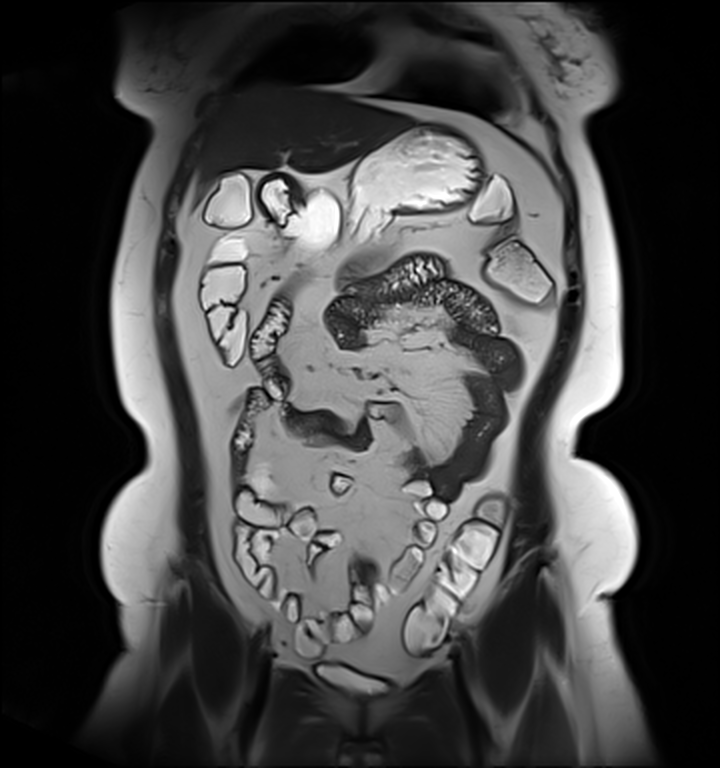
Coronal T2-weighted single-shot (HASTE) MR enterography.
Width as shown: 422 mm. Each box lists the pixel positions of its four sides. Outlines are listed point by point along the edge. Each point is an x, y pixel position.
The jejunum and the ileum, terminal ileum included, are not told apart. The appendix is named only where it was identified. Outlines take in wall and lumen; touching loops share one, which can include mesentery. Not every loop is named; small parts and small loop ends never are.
This slice shows the stomach on both sides of the midline, the small bowel on both sides of the midline, the transverse colon on both sides of the midline, the descending colon on the patient's left and the sigmoid colon.
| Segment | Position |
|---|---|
| stomach | outline (432, 120) (465, 130) (479, 142) (487, 160) (485, 183) (459, 209) (439, 215) (396, 215) (383, 231) (363, 237) (348, 233) (342, 225) (339, 239) (321, 251) (274, 235) (276, 226) (268, 225) (260, 215) (254, 188) (262, 174) (270, 170) (291, 174) (304, 196) (312, 186) (327, 188) (339, 200) (343, 214) (348, 197) (346, 180) (364, 152) (381, 146) (402, 130) |
| small bowel | outline (380, 246) (397, 246) (400, 254) (412, 248) (437, 252) (449, 262) (445, 272) (448, 280) (469, 284) (487, 294) (499, 314) (499, 335) (511, 338) (523, 352) (525, 383) (517, 391) (503, 392) (513, 419) (493, 440) (491, 469) (483, 479) (465, 484) (451, 513) (439, 522) (439, 539) (429, 548) (419, 581) (379, 615) (374, 615) (374, 584) (384, 581) (390, 562) (412, 541) (412, 524) (422, 515) (412, 507) (418, 498) (402, 491) (408, 470) (398, 463) (402, 452) (412, 444) (385, 421) (374, 421) (371, 435) (375, 441) (363, 453) (352, 453) (345, 447) (304, 445) (280, 425) (277, 405) (268, 407) (253, 420) (257, 439) (249, 456) (247, 479) (255, 491) (266, 500) (287, 502) (292, 512) (311, 506) (318, 526) (343, 536) (343, 541) (317, 562) (313, 573) (306, 571) (301, 539) (276, 537) (271, 546) (271, 565) (277, 568) (279, 585) (301, 594) (302, 616) (315, 616) (320, 610) (349, 612) (349, 619) (365, 634) (359, 643) (328, 647) (321, 659) (304, 661) (292, 649) (292, 626) (260, 597) (230, 559) (230, 528) (238, 519) (230, 497) (230, 436) (242, 406) (235, 413) (230, 413) (228, 406) (248, 386) (260, 385) (260, 376) (250, 361) (248, 342) (256, 322) (264, 315) (268, 296) (288, 276) (304, 270) (311, 274) (311, 281) (293, 296) (291, 327) (277, 342) (277, 351) (293, 380) (289, 401) (298, 408) (329, 408) (351, 428) (360, 419) (366, 400) (395, 398) (405, 408) (415, 434) (413, 443) (423, 450) (430, 468) (458, 445) (464, 424) (470, 419) (472, 402) (462, 372) (484, 371) (475, 355) (463, 345) (452, 343) (450, 334) (456, 326) (448, 314) (427, 303) (398, 303) (365, 330) (369, 343) (359, 349) (338, 349) (334, 345) (322, 319) (330, 302) (344, 295) (336, 293) (334, 276) (350, 254); box left=328, top=470, right=353, bottom=497 |
| transverse colon | box left=196, top=170, right=253, bottom=369; outline (492, 174) (505, 174) (509, 178) (517, 213) (512, 213) (507, 221) (497, 225) (472, 225) (468, 221) (470, 204) |
| descending colon | outline (512, 214) (519, 218) (519, 237) (543, 262) (555, 284) (557, 299) (551, 305) (524, 307) (514, 303) (492, 291) (480, 275) (486, 257) (482, 248) |
| sigmoid colon | box left=348, top=554, right=379, bottom=635; outline (496, 490) (503, 490) (509, 500) (509, 519) (495, 561) (483, 572) (475, 591) (459, 610) (437, 653) (433, 657) (406, 655) (398, 635) (400, 618) (434, 581) (442, 548) (456, 526) (472, 517) (482, 496) |